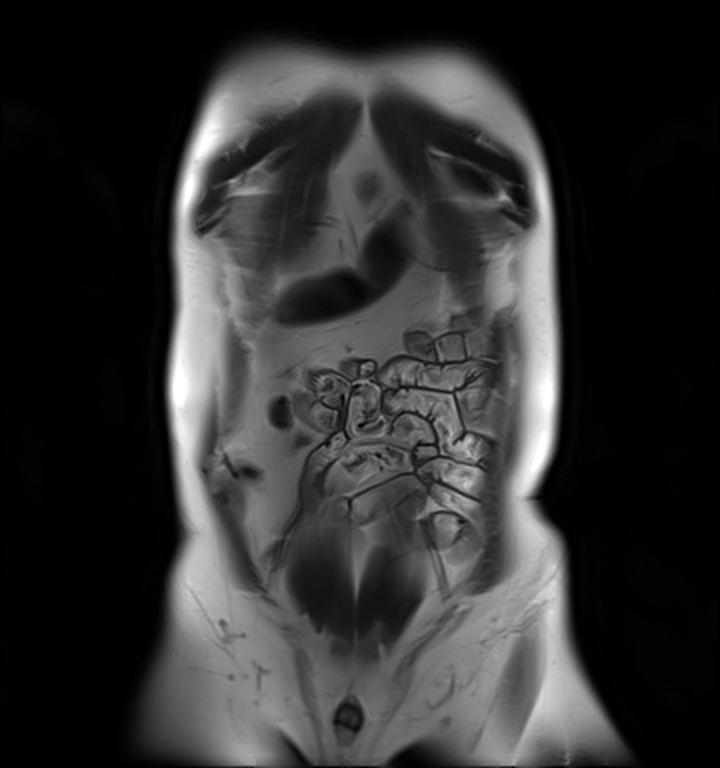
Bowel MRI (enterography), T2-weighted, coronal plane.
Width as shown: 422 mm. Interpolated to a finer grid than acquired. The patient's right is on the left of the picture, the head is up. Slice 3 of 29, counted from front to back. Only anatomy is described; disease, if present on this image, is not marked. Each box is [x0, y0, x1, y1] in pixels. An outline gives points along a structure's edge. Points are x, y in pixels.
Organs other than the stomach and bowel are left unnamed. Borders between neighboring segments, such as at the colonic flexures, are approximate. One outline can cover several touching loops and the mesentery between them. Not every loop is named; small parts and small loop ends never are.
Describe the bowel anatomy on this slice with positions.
This slice shows the small intestine (jejunum and ileum) on both sides and the transverse colon on both sides.
The small intestine (jejunum and ileum) occupies outline 468,312 477,316 479,329 487,336 491,375 487,403 475,417 465,420 465,427 493,444 483,466 479,507 469,516 471,533 449,547 432,547 407,499 363,525 336,519 330,509 333,497 322,497 313,505 306,505 300,497 304,460 326,436 306,425 295,413 289,429 276,429 268,417 272,398 291,398 304,387 304,372 310,368 337,368 346,358 371,358 381,366 406,351 406,330 425,330 435,336 448,329 452,316, not counting the area inside outline 386,436 395,436 396,438 399,438 403,442 403,445 378,445 377,443 368,443 367,441 362,441 362,438 381,440 and outline 428,500 431,500 434,504 437,504 439,507 437,509 434,509 433,511 430,511 429,513 426,513 424,515 424,512 426,511 426,506 428,505.
The transverse colon appears in 2 parts: outline 392,218 399,218 407,226 409,261 387,293 365,309 327,323 300,325 280,319 278,310 296,286 342,268 361,270 368,234; outline 458,164 467,168 470,172 479,172 489,176 495,186 493,193 491,195 476,195 473,191 470,191 466,187 464,180 460,179 454,171.